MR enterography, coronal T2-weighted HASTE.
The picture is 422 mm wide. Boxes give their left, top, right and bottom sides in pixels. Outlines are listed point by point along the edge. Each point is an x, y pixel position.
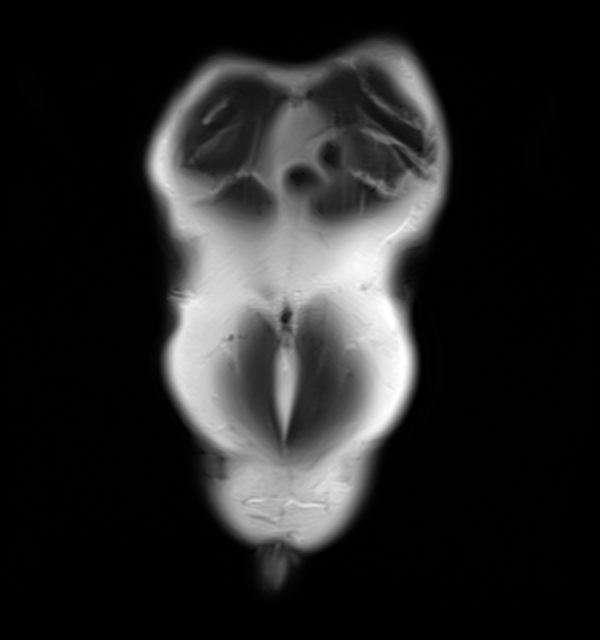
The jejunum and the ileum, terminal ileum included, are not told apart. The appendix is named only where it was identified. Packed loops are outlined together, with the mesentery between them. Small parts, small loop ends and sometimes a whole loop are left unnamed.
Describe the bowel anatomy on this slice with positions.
The slice passes through the transverse colon.
Transverse colon, 2 separate parts: box left=280, top=164, right=321, bottom=195; box left=320, top=134, right=347, bottom=175.